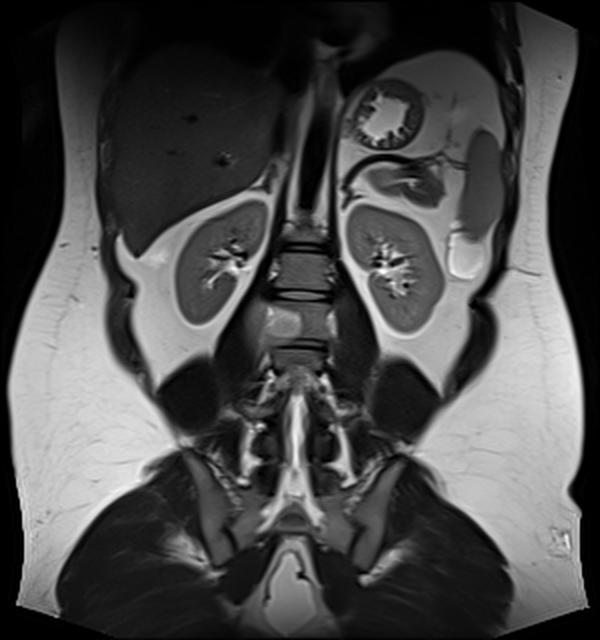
Magnetic resonance enterography at 3 T, coronal T2 HASTE.
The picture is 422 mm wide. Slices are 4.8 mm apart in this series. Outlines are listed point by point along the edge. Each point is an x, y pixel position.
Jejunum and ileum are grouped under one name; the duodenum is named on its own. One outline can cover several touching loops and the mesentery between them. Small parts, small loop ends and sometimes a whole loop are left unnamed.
The slice passes through the stomach on the patient's left, the descending colon on the patient's left and the rectum.
Stomach: outline (384, 78) (401, 78) (413, 84) (423, 96) (425, 121) (415, 139) (399, 149) (370, 149) (354, 141) (350, 133) (350, 118) (356, 104) (374, 82).
The descending colon is seen at outline (454, 220) (463, 224) (463, 229) (472, 240) (483, 242) (487, 248) (485, 267) (471, 281) (456, 281) (446, 271) (444, 248) (450, 224).
The rectum is seen at outline (284, 550) (295, 550) (301, 556) (305, 575) (315, 586) (317, 600) (315, 617) (293, 637) (274, 633) (262, 617) (266, 580).